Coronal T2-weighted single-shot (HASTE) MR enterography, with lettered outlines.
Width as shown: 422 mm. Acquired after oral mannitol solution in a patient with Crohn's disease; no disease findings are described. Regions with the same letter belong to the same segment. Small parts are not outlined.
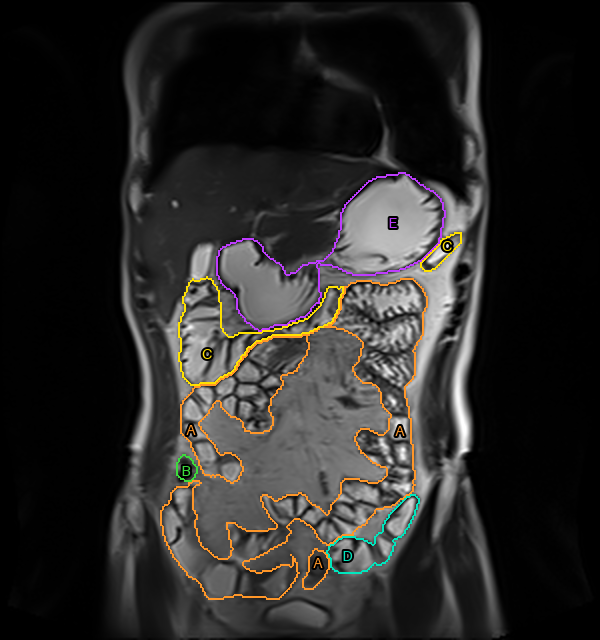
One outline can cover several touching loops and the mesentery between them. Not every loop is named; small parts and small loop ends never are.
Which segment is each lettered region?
A: small bowel
B: ascending colon
C: transverse colon
D: sigmoid colon
E: stomach